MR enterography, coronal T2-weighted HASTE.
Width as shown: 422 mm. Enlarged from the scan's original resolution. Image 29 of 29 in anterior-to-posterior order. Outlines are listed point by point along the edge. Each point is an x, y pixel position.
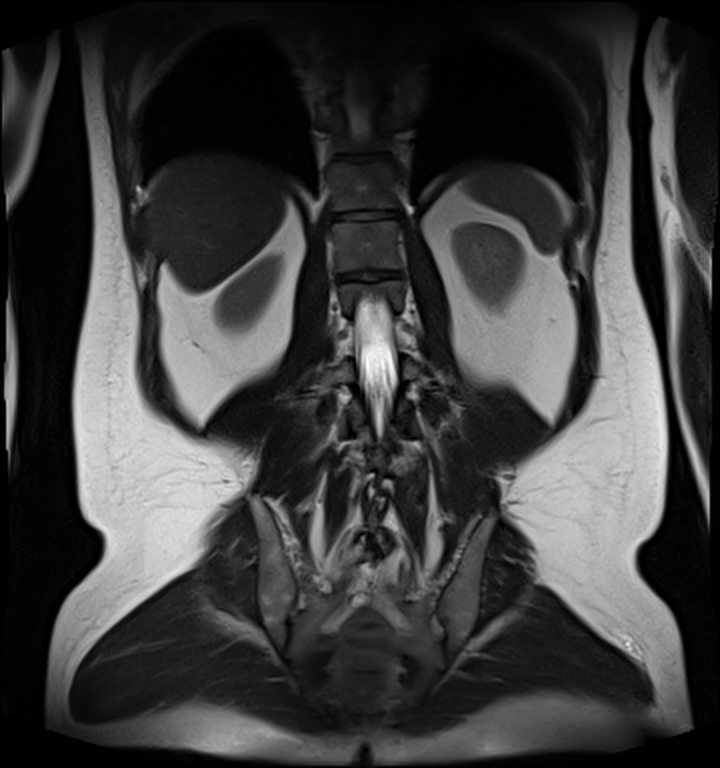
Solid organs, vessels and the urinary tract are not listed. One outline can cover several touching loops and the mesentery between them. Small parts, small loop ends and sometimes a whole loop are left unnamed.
This image shows no part of the stomach, small intestine, colon or rectum.